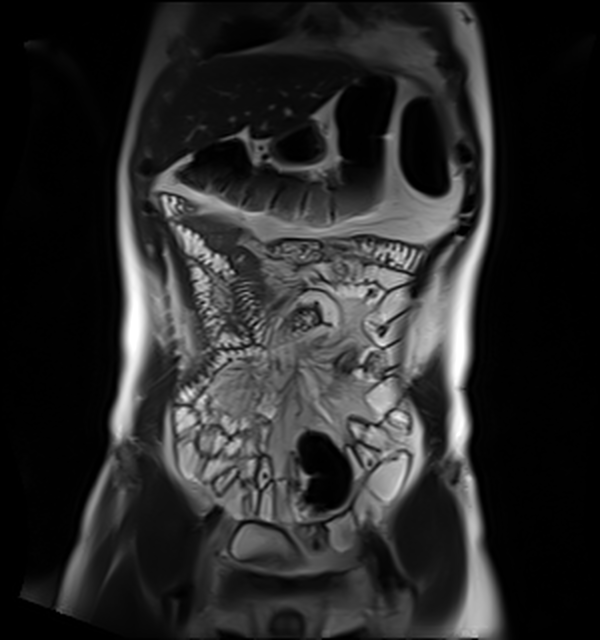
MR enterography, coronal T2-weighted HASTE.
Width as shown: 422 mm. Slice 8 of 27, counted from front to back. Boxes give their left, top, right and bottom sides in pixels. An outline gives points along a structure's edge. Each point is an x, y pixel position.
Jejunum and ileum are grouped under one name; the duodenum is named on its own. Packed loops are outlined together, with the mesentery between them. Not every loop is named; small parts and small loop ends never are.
Bowel segments:
- Stomach: box left=268, top=120, right=327, bottom=165
- Small intestine: outline (162, 192) (177, 194) (193, 204) (195, 211) (192, 216) (217, 220) (243, 230) (235, 245) (245, 246) (257, 256) (259, 277) (271, 290) (271, 303) (275, 304) (271, 313) (282, 318) (294, 309) (300, 288) (310, 283) (312, 266) (298, 265) (287, 257) (276, 255) (270, 242) (278, 238) (325, 240) (375, 234) (410, 244) (423, 244) (433, 254) (431, 269) (413, 302) (403, 336) (399, 375) (403, 380) (403, 409) (411, 420) (407, 443) (403, 449) (378, 461) (357, 481) (352, 477) (352, 466) (346, 454) (338, 446) (341, 448) (352, 439) (346, 429) (346, 418) (350, 414) (372, 419) (372, 410) (364, 401) (368, 386) (338, 373) (334, 369) (334, 358) (346, 348) (359, 350) (370, 343) (362, 331) (362, 320) (368, 308) (359, 299) (338, 297) (341, 321) (337, 327) (318, 325) (269, 348) (271, 369) (259, 385) (279, 394) (279, 411) (271, 422) (267, 453) (271, 456) (276, 478) (286, 475) (286, 464) (292, 452) (299, 452) (299, 467) (313, 474) (301, 492) (301, 501) (311, 506) (317, 515) (303, 523) (254, 525) (250, 529) (232, 519) (218, 505) (207, 485) (186, 481) (176, 469) (170, 423) (172, 402) (178, 384) (200, 346) (194, 337) (196, 308) (192, 301) (192, 284) (184, 271) (184, 254) (180, 251) (172, 224) (160, 205), excluding the area inside outline (214, 276) (229, 290) (229, 311) (220, 309) (214, 301) and outline (232, 362) (249, 364) (249, 379) (255, 384) (251, 390) (251, 411) (239, 417) (218, 409) (216, 398) (208, 393) (214, 376)
- Transverse colon: outline (366, 74) (385, 74) (397, 82) (391, 121) (385, 134) (381, 199) (369, 213) (340, 219) (327, 227) (314, 227) (301, 217) (282, 219) (269, 211) (246, 211) (215, 195) (194, 191) (174, 177) (174, 170) (187, 162) (198, 148) (234, 136) (245, 142) (249, 157) (256, 166) (269, 164) (280, 172) (307, 172) (314, 178) (333, 172) (340, 163) (334, 106) (346, 86)
- Descending colon: box left=398, top=96, right=451, bottom=197
- Sigmoid colon: outline (388, 458) (411, 460) (399, 495) (373, 523) (359, 530) (357, 543) (349, 551) (334, 551) (328, 547) (321, 555) (310, 553) (294, 535) (294, 526) (325, 520) (341, 512) (352, 501) (366, 474) (378, 462); outline (304, 430) (325, 432) (347, 458) (353, 489) (347, 501) (335, 511) (316, 513) (311, 505) (302, 501) (302, 492) (314, 475) (300, 467) (298, 436)